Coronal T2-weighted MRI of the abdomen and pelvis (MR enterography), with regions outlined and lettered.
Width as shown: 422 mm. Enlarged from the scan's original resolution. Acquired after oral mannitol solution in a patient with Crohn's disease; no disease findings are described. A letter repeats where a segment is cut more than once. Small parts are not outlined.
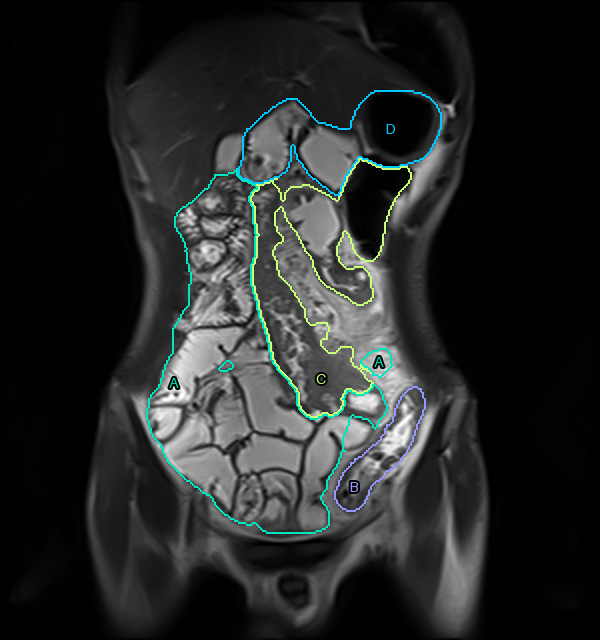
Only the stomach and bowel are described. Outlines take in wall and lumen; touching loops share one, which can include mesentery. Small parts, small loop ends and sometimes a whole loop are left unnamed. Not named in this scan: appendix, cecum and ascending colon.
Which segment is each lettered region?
A: small intestine
B: sigmoid colon
C: transverse colon
D: stomach